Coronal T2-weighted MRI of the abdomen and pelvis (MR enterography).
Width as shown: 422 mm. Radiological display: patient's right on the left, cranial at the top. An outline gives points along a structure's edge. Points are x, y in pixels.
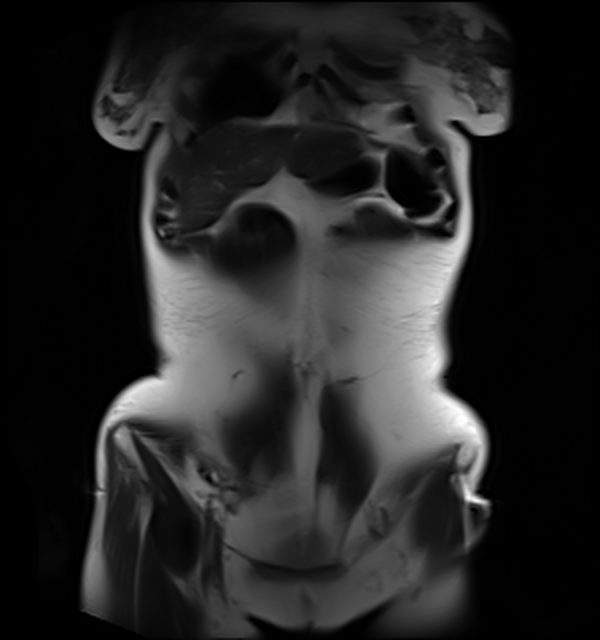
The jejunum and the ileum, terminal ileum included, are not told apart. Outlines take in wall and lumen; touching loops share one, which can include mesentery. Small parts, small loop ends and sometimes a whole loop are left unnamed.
This slice shows the stomach, the small intestine on the patient's right and the transverse colon on both sides of the midline.
The stomach is seen at outline (362, 158) (371, 158) (379, 166) (377, 183) (371, 189) (345, 197) (318, 197) (312, 191) (312, 182) (318, 176) (327, 178).
The small intestine is seen at outline (204, 458) (231, 470) (229, 483) (239, 488) (243, 494) (233, 511) (222, 501) (222, 488) (210, 485) (200, 477) (198, 462).
The transverse colon appears in 2 parts: outline (250, 202) (269, 202) (287, 216) (295, 228) (293, 239) (283, 247) (242, 245) (234, 241) (232, 228) (236, 210); outline (394, 150) (409, 152) (431, 174) (441, 196) (439, 207) (427, 217) (418, 217) (419, 227) (405, 241) (361, 247) (336, 243) (330, 237) (330, 228) (336, 222) (351, 218) (354, 210) (364, 202) (383, 204) (398, 218) (406, 213) (388, 195) (384, 185) (386, 160).